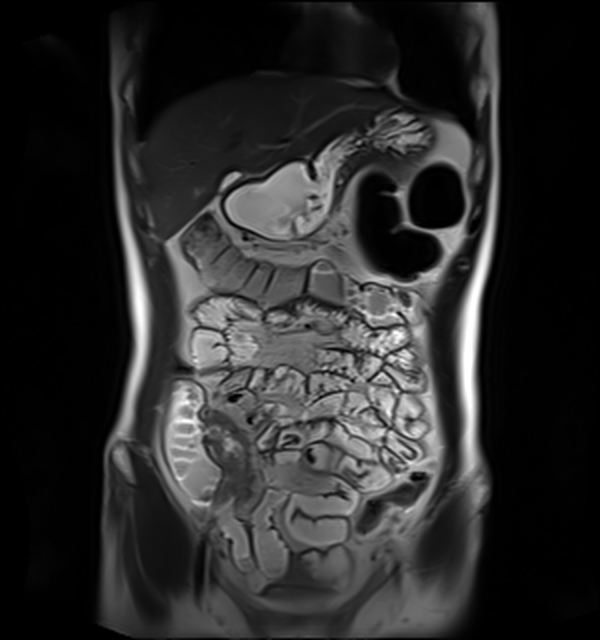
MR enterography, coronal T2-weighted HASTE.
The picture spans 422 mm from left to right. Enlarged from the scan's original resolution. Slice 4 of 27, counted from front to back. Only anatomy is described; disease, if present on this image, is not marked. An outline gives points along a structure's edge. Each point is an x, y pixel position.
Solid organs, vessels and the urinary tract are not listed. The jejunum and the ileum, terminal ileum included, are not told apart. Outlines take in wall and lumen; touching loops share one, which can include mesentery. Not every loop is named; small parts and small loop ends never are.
The slice passes through the stomach on both sides of the midline, the small intestine on both sides of the midline, the cecum to the right of the midline, the ascending colon to the right of the midline, the transverse colon on both sides of the midline and the sigmoid colon to the left of the midline.
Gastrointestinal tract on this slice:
- Stomach: outline 396,102 423,114 437,128 435,147 422,155 417,163 378,163 356,171 339,205 333,208 329,223 315,235 293,243 276,243 232,227 220,213 220,200 232,184 244,178 265,176 286,160 307,158 328,138 371,120 376,112
- Small intestine: outline 210,294 251,300 262,312 286,302 309,300 351,312 372,330 409,326 411,343 421,354 421,369 427,378 425,391 417,396 421,411 429,420 427,429 421,434 423,447 419,459 391,485 361,498 359,519 351,533 339,542 351,548 355,564 355,575 347,591 332,591 316,581 304,571 300,554 296,553 291,558 287,575 267,593 258,593 230,557 230,546 218,529 214,513 224,470 206,453 206,440 200,433 196,416 204,404 231,414 247,432 250,446 254,443 254,428 246,423 239,407 221,395 216,397 210,393 212,386 204,385 192,375 194,366 188,336 194,320 190,310, not counting the area inside outline 236,320 250,324 263,324 267,320 271,329 280,334 317,330 324,336 335,336 335,343 326,343 319,339 309,342 309,355 314,362 321,364 319,369 313,371 304,371 297,365 254,365 250,363 250,358 262,349 262,342 259,337 252,337 251,333 236,327, outline 354,382 367,382 369,387 361,391 354,391 352,389, outline 252,446 261,450 274,466 301,460 310,470 333,476 339,486 335,495 282,491 277,487 270,487 261,492 251,511 238,515 234,510 247,504 254,491 and outline 278,506 279,506 279,511 281,512 281,521 283,522 283,527 287,530 287,533 294,540 299,540 304,544 313,544 314,546 323,546 324,544 335,544 335,545 332,545 327,549 314,549 313,547 302,547 301,549 296,549 295,551 292,551 292,544 287,539 284,539 278,533 278,530 274,527 274,524 270,519 270,512 273,512
- Cecum: outline 162,430 199,432 205,440 205,453 223,470 209,517 204,517 191,503 182,501 172,483 160,453
- Ascending colon: outline 174,378 199,380 209,396 209,405 200,405 195,416 199,431 162,429 164,404 170,391 168,384
- Transverse colon: outline 206,210 213,214 248,258 303,266 323,256 340,272 351,274 354,280 399,284 417,290 429,311 423,314 419,323 406,321 387,329 372,329 351,311 309,299 284,299 277,307 262,311 255,301 245,297 206,293 204,282 184,261 176,241 186,226; outline 438,160 449,160 459,170 465,190 465,211 457,225 423,230 439,236 443,244 445,253 439,267 435,271 420,271 419,279 415,281 396,281 387,275 368,271 350,229 352,192 356,184 378,164 413,164 419,170, not counting the area inside outline 406,180 407,180 407,217 409,218 409,221 413,225 410,225 407,221 404,221 404,206 402,205 400,198 398,197 398,190 400,189 400,186 398,184 403,184
- Sigmoid colon: outline 412,470 427,470 433,476 431,485 421,494 417,503 409,507 390,505 373,531 365,537 356,535 354,532 364,500 389,492 402,478 407,478